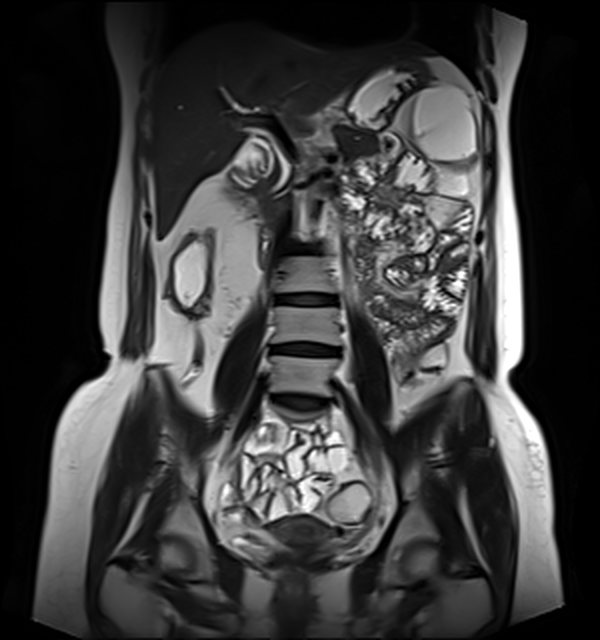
Bowel MRI (enterography), T2-weighted, coronal plane.
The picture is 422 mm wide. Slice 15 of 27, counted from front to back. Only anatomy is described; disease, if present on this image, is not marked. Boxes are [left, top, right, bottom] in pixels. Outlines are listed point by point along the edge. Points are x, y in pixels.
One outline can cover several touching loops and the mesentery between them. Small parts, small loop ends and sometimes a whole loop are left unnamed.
This slice shows the stomach on the left side, the duodenum on both sides, the small intestine on both sides, the appendix on the right side, the cecum on the right side, the ascending colon on the right side, the transverse colon on the left side, the descending colon on the left side and the sigmoid colon on the left side.
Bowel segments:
- Stomach: box [344, 60, 431, 131]
- Duodenum: outline 248,134 265,136 275,152 275,167 271,175 258,181 251,189 241,190 259,202 257,213 263,218 261,223 275,236 267,252 267,265 263,269 256,265 256,224 246,215 243,207 230,205 222,195 222,186 228,181 226,174 230,169 232,154; outline 344,170 351,170 355,174 367,200 357,221 353,223 346,221 338,203 340,174
- Small intestine: outline 316,420 327,420 334,430 339,430 351,454 349,465 335,476 333,489 321,500 319,507 311,513 292,513 265,525 249,519 243,523 226,519 218,507 218,492 224,482 236,477 238,454 244,440 260,424 271,424 273,443 269,455 283,454 288,447 288,430, minus the area inside outline 262,456 269,456 271,459 266,459 265,461 258,461 258,458 261,458; outline 384,132 395,132 406,148 421,152 433,166 433,195 425,200 425,211 436,228 443,228 460,204 469,202 473,208 467,260 469,279 455,331 445,341 424,345 421,351 412,353 403,363 392,361 382,345 374,322 362,303 354,265 356,224 368,200 350,166 358,156 373,154 378,149 378,136, minus the area inside outline 386,244 395,244 399,250 399,255 396,255 389,263 382,265 378,273 378,256
- Appendix: outline 196,328 205,340 205,363 201,373 187,387 182,387 178,378 192,361
- Cecum: outline 166,284 193,292 211,306 211,311 203,319 186,319 183,315 176,315 160,301 160,290
- Ascending colon: box [166, 230, 217, 303]
- Transverse colon: outline 430,86 455,86 463,90 471,113 462,111 428,133 418,149 410,141 410,108 414,98; outline 470,156 473,156 469,168 471,191 467,201 460,203 453,211 448,211 445,205 434,199 432,162 455,162
- Descending colon: outline 462,112 473,114 477,124 475,155 455,161 430,161 420,151 422,140
- Sigmoid colon: box [326, 480, 373, 525]; box [396, 342, 451, 399]